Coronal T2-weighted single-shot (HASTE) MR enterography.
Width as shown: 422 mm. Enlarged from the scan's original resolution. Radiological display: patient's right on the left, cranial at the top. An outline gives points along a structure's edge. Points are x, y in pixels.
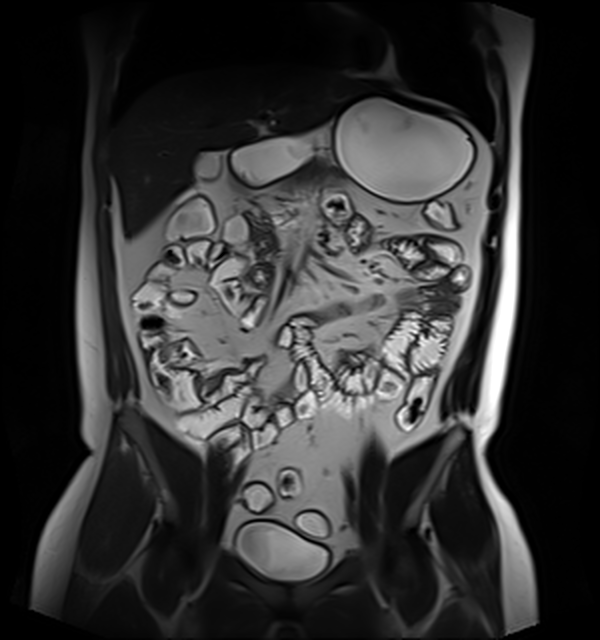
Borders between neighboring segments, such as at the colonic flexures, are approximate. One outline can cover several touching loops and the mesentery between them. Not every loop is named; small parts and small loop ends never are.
The stomach appears in 2 parts: outline 280,134 309,134 315,144 315,155 291,175 261,189 242,185 228,171 226,158 232,148; outline 372,94 413,100 461,122 477,146 477,159 469,175 455,189 417,205 388,203 356,185 336,163 332,151 332,126 346,106.
The duodenum occupies outline 230,172 242,186 247,188 247,191 243,195 238,195 228,185 228,174.
Small intestine, 2 separate parts: outline 252,206 261,206 270,214 293,214 287,225 277,228 283,255 275,260 273,287 257,327 247,333 240,331 238,320 222,307 208,285 208,274 201,267 182,267 169,280 170,290 201,290 201,297 179,317 172,319 163,309 132,309 130,296 144,281 148,268 160,259 164,246 204,238 217,240 230,216, minus the area inside outline 242,278 252,288 255,288 257,293 248,293 242,285; outline 322,188 347,192 355,209 373,226 374,240 437,234 459,242 463,248 463,261 471,268 471,283 461,294 461,307 453,320 449,345 437,369 430,367 427,371 414,373 401,395 389,401 376,399 351,419 322,409 313,419 296,421 281,430 273,445 254,451 239,465 232,465 227,451 194,439 176,427 176,412 158,395 154,389 156,386 150,381 152,352 169,348 180,334 185,334 195,344 199,361 213,362 209,366 212,372 218,368 237,368 242,358 265,354 267,363 253,385 267,398 290,379 294,367 288,352 274,345 276,330 292,314 315,312 332,302 357,302 378,292 385,294 387,301 381,307 361,315 338,317 313,330 313,345 321,361 333,370 336,350 365,350 371,342 377,352 400,315 396,294 422,285 383,247 352,253 346,245 344,232 334,227 318,207.
The ascending colon lies at outline 148,314 157,314 165,322 165,341 157,351 146,351 136,341 136,328.
Transverse colon, 2 separate parts: outline 194,192 205,194 213,202 217,227 209,237 187,243 170,243 164,237 166,220 178,202; outline 436,198 453,206 459,222 457,231 434,229 424,221 420,213 422,204.
The descending colon lies at outline 430,368 437,370 435,389 427,409 418,411 413,405 402,401 402,394 410,389 414,374 421,376.
The sigmoid colon lies in 4 separate regions: outline 250,480 263,480 273,488 275,509 269,515 250,515 234,501 236,490; outline 284,466 299,468 303,476 303,487 293,499 282,499 278,495 276,474; outline 306,508 317,508 329,518 329,537 310,537 294,525 294,516; outline 402,402 413,406 418,412 427,410 423,421 409,433 398,431 394,425 394,412.